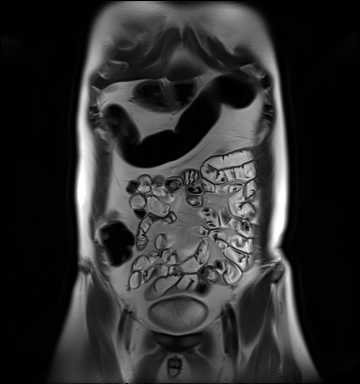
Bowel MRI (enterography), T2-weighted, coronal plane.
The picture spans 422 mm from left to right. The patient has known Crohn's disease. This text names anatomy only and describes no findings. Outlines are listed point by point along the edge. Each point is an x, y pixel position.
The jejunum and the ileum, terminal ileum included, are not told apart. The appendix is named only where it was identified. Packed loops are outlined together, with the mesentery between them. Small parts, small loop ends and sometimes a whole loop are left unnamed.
Seen on this image: the stomach, the small intestine on both sides of the midline, the cecum on the patient's right and the transverse colon on both sides of the midline.
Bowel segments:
- Stomach: outline 144,81 160,81 168,86 193,81 196,90 191,100 181,109 173,112 160,112 144,107 134,99 134,88
- Small intestine: outline 247,147 252,148 254,152 256,165 255,180 257,184 257,189 251,201 256,208 256,214 252,220 255,227 252,238 253,248 251,254 253,261 251,266 242,274 234,285 223,282 211,283 207,293 204,295 190,291 181,291 148,300 144,297 144,291 153,282 154,276 137,288 130,288 128,279 133,261 138,256 148,255 156,249 154,240 157,235 164,234 166,245 172,250 194,248 203,237 197,229 205,223 205,220 199,214 197,207 187,203 185,187 181,186 173,194 174,200 169,205 176,219 171,223 165,223 161,220 155,221 146,233 147,244 143,249 138,250 136,247 136,233 140,219 135,215 129,204 130,195 125,189 128,181 133,180 142,174 147,174 151,177 161,175 167,178 178,175 185,169 198,170 204,160 210,156 222,155, excluding the area inside outline 209,193 229,194 227,206 230,215 224,212 217,212 211,207 204,206 204,195, outline 231,227 234,228 236,234 229,236 224,233 222,228 and outline 207,239 210,239 215,243 216,246 221,251 224,259 217,258 211,263 209,263 210,252
- Cecum: outline 113,221 123,222 127,229 133,233 132,257 122,266 113,266 110,263 99,237 100,228
- Transverse colon: outline 222,74 233,74 250,84 256,95 247,107 234,109 223,105 218,120 199,143 176,160 155,167 141,168 132,166 122,159 103,119 103,109 107,104 116,103 122,106 137,126 140,136 144,137 161,130 173,129 182,112 195,99 201,90 213,78